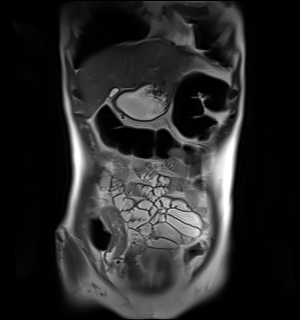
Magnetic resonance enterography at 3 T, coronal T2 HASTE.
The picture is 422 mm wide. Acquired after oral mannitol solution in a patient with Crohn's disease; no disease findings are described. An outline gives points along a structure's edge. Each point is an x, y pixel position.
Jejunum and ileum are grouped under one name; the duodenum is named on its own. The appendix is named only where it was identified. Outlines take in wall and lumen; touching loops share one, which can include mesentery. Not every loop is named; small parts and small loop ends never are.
Seen on this image: the stomach on both sides, the small intestine on both sides, the cecum on the right side, the transverse colon on both sides and the sigmoid colon on the left side.
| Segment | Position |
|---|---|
| stomach | outline (196, 63) (200, 63) (203, 66) (201, 68) (198, 66) (180, 74) (172, 88) (171, 101) (167, 111) (154, 120) (134, 120) (127, 117) (122, 112) (120, 113) (113, 106) (112, 99) (120, 91) (124, 89) (134, 89) (147, 83) (152, 83) (154, 85) (159, 84) (180, 69) |
| small intestine | outline (103, 151) (114, 152) (128, 160) (128, 173) (125, 179) (127, 184) (134, 181) (139, 183) (145, 181) (135, 172) (134, 165) (140, 166) (146, 161) (176, 157) (187, 165) (189, 165) (189, 174) (185, 178) (190, 180) (190, 181) (186, 189) (194, 190) (196, 192) (198, 197) (195, 206) (202, 207) (206, 210) (206, 213) (202, 218) (207, 223) (208, 226) (200, 236) (197, 236) (178, 248) (157, 248) (148, 245) (141, 252) (135, 255) (137, 262) (142, 270) (142, 275) (137, 282) (129, 280) (125, 270) (122, 276) (118, 274) (118, 270) (111, 263) (108, 264) (104, 258) (110, 242) (111, 230) (100, 212) (104, 206) (111, 205) (114, 207) (115, 205) (109, 192) (102, 188) (100, 181) (105, 169) (114, 175) (116, 174) (117, 169) (114, 166) (112, 160) (107, 161) (103, 158) (101, 154), excluding the area inside outline (174, 190) (175, 190) (176, 191) (178, 191) (179, 192) (183, 192) (184, 191) (185, 191) (184, 192) (184, 195) (185, 196) (185, 198) (187, 201) (187, 203) (188, 204) (188, 205) (187, 204) (187, 203) (185, 201) (185, 200) (181, 196) (177, 196) (176, 195) (173, 195) (174, 194) (173, 191) |
| cecum | outline (98, 215) (102, 225) (109, 232) (108, 246) (104, 250) (98, 249) (93, 246) (88, 234) (89, 219) (96, 217) |
| transverse colon | outline (104, 104) (111, 106) (113, 111) (117, 114) (121, 121) (126, 123) (126, 125) (130, 124) (151, 128) (155, 131) (159, 127) (165, 127) (180, 143) (203, 148) (204, 150) (201, 152) (201, 162) (187, 164) (176, 156) (171, 156) (168, 158) (138, 159) (132, 155) (124, 156) (119, 154) (116, 148) (107, 147) (96, 133) (94, 126) (95, 113); outline (195, 71) (202, 71) (215, 75) (220, 79) (230, 83) (225, 100) (227, 109) (218, 113) (212, 112) (203, 107) (204, 111) (211, 117) (215, 118) (218, 124) (210, 134) (209, 138) (202, 141) (195, 138) (185, 138) (178, 132) (171, 120) (173, 98) (178, 84) (183, 76), excluding the area inside outline (199, 92) (200, 93) (200, 95) (203, 98) (205, 97) (205, 98) (202, 101) (200, 100) (200, 99) (199, 98) |
| sigmoid colon | outline (199, 240) (201, 244) (201, 247) (204, 251) (203, 254) (197, 255) (189, 261) (188, 264) (185, 264) (184, 248) (192, 246) |